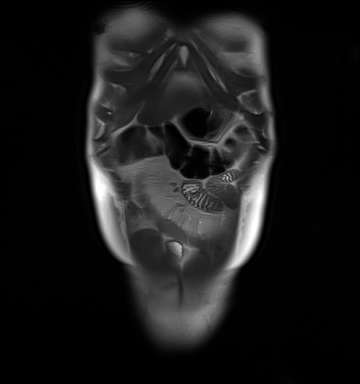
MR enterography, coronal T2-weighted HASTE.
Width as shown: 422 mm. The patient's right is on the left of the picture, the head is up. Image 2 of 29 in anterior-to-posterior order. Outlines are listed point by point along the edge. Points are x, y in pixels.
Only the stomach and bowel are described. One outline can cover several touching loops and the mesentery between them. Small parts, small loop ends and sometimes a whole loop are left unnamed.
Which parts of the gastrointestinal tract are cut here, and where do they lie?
The stomach is seen at outline 205,104 214,104 221,112 230,116 220,134 209,141 192,138 179,124 179,118 184,112 194,106.
Jejunum/ileum: outline 223,171 230,172 233,179 222,188 211,210 204,211 196,208 182,194 181,185 184,181 197,180 204,184 213,175.
Transverse colon: outline 167,122 172,123 181,135 192,145 220,148 223,146 224,141 229,138 232,132 239,126 246,126 248,128 255,139 255,143 230,169 224,169 218,173 210,174 205,178 187,178 183,176 177,169 174,169 170,165 165,153 156,156 144,156 134,161 121,163 106,163 100,157 103,151 116,145 121,135 127,129 140,126 145,130 144,139 148,141 158,137 151,128 153,126 163,127.